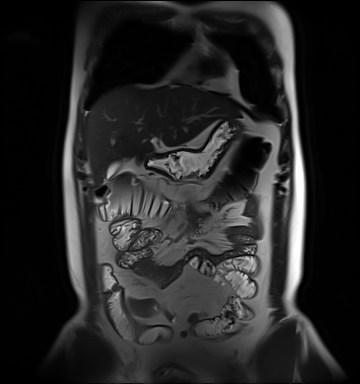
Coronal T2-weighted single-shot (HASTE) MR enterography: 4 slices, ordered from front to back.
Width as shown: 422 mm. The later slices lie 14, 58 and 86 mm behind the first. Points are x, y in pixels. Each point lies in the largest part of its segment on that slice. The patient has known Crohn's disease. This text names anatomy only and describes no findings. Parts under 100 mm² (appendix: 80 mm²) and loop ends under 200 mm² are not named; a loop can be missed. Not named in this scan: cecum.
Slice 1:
Stomach (182, 164), jejunum/ileum (251, 261), ascending colon (102, 195), transverse colon (250, 155), sigmoid colon (231, 335).
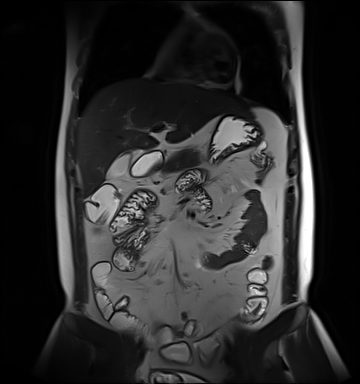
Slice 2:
Stomach (233, 134), jejunum/ileum (125, 219), ascending colon (102, 199), transverse colon (108, 215), descending colon (265, 163), sigmoid colon (207, 347).
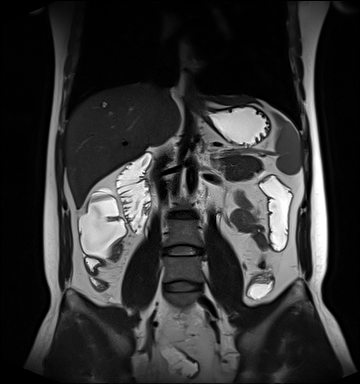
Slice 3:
Stomach (245, 126), duodenum (132, 187), jejunum/ileum (254, 214), ascending colon (100, 227), descending colon (279, 196), rectum (187, 368).
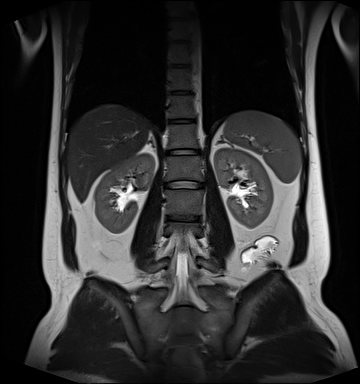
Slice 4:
Descending colon (263, 248).
Course from stomach to rectum: stomach (slices 1, 2 and 3); duodenum (slice 3); jejunum/ileum (slices 1, 2 and 3); ascending colon (slices 1, 2 and 3); transverse colon (slices 1 and 2); descending colon (slices 2, 3 and 4); sigmoid colon (slices 1 and 2); rectum (slice 3).